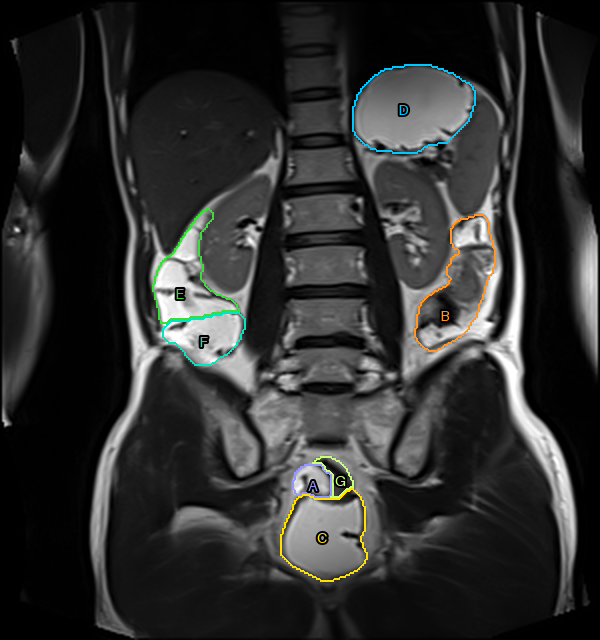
Magnetic resonance enterography at 3 T, coronal T2 HASTE, with lettered outlines.
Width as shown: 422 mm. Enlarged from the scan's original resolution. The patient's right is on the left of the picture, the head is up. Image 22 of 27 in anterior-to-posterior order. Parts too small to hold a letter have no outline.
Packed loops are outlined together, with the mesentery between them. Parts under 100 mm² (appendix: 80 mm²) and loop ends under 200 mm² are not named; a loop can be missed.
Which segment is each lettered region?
A: small intestine
B: descending colon
C: rectum
D: stomach
E: ascending colon
F: cecum
G: sigmoid colon